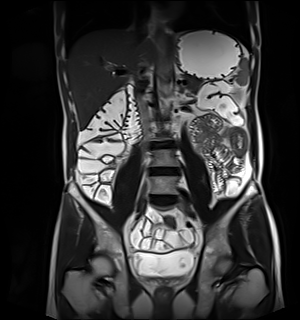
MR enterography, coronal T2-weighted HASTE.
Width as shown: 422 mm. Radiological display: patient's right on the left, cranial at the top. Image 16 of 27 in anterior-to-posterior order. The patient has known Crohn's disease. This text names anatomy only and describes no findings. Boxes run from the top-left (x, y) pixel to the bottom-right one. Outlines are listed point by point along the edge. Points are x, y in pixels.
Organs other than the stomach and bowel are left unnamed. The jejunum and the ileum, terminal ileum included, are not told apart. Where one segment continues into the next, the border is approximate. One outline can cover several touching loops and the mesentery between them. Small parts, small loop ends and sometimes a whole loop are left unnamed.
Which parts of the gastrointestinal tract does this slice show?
Seen on this image: the stomach to the left of the midline, the duodenum to the right of the midline, the small intestine (jejunum and ileum) on both sides of the midline, the cecum to the right of the midline, the ascending colon to the right of the midline, the descending colon to the left of the midline and the sigmoid colon.
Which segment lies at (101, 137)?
Ascending colon.
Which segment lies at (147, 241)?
Small intestine (jejunum and ileum).
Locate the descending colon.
Outline 213,79 223,79 232,85 230,96 239,107 244,118 242,126 234,126 214,111 201,110 194,105 198,89 206,82.
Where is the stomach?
Box (176, 29) to (242, 81).